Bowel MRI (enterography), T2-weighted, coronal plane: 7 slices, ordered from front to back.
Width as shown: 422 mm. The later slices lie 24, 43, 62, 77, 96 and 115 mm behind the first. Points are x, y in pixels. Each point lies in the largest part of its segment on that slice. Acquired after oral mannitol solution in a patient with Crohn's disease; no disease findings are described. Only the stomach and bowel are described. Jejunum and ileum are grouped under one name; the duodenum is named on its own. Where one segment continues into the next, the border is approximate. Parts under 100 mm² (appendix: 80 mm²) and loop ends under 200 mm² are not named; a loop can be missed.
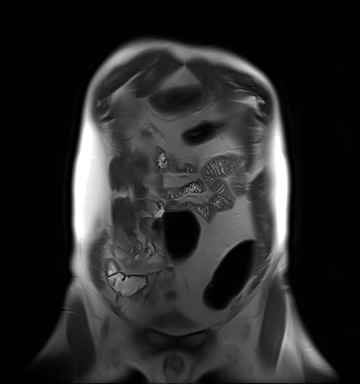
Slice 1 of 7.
Stomach (176, 100), small intestine (158, 213), transverse colon (205, 131), descending colon (231, 276), sigmoid colon (181, 230).
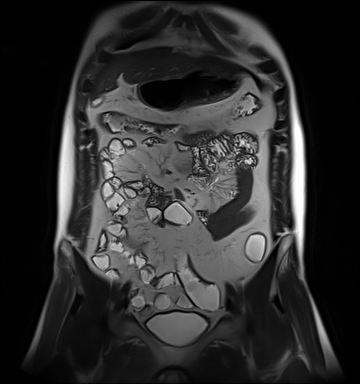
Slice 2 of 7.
Stomach (198, 86), small intestine (109, 168), transverse colon (115, 122), descending colon (255, 247), sigmoid colon (206, 295).
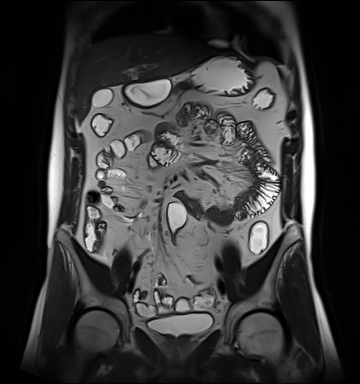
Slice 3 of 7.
Stomach (227, 75), small intestine (270, 194), cecum (93, 241), ascending colon (92, 214), transverse colon (264, 99), descending colon (259, 235), sigmoid colon (176, 213).
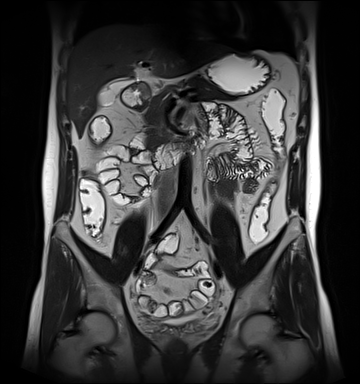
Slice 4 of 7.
Stomach (237, 75), duodenum (166, 156), small intestine (261, 166), ascending colon (93, 205), transverse colon (101, 123), descending colon (273, 103), sigmoid colon (169, 245), rectum (177, 348).
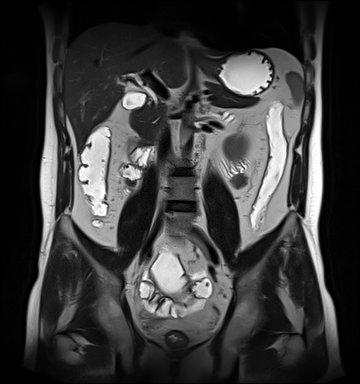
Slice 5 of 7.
Stomach (248, 74), duodenum (143, 157), small intestine (143, 286), ascending colon (92, 174), transverse colon (101, 128), descending colon (278, 145), sigmoid colon (167, 272), rectum (175, 339).
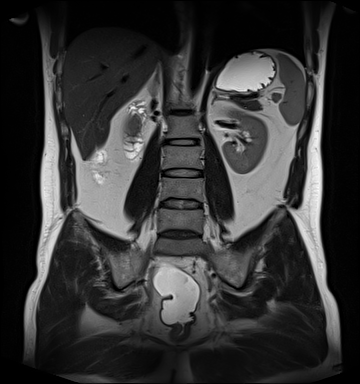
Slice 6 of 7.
Stomach (253, 71), duodenum (132, 147), sigmoid colon (169, 280), rectum (178, 312).
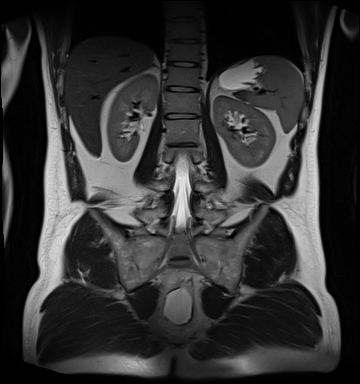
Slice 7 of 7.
Stomach (243, 76), rectum (178, 308).
In order along the tract: stomach on slices 1, 2, 3, 4, 5, 6 and 7; duodenum on slices 4, 5 and 6; small intestine on slices 1, 2, 3, 4 and 5; cecum on slice 3; ascending colon on slices 3, 4 and 5; transverse colon on slices 1, 2, 3, 4 and 5; descending colon on slices 1, 2, 3, 4 and 5; sigmoid colon on slices 1, 2, 3, 4, 5 and 6; rectum on slices 4, 5, 6 and 7.